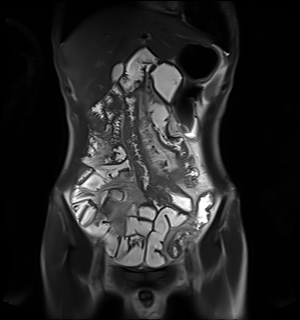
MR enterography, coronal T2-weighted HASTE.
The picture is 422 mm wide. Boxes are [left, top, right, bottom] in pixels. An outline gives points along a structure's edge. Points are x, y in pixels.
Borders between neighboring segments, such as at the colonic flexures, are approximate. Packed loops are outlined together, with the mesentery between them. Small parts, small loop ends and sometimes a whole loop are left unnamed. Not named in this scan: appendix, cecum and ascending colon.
Gastrointestinal tract on this slice:
- Stomach: outline 185,40 199,40 205,42 219,52 221,57 220,66 210,81 195,83 185,79 181,80 170,103 165,103 153,90 152,83 147,73 146,81 142,89 133,93 125,93 120,88 119,80 124,75 125,61 137,48 147,46 161,60 174,64 175,48 181,41
- Jejunum/ileum: outline 121,75 123,75 118,80 118,86 126,94 123,100 127,109 127,113 124,119 124,137 130,149 131,162 135,168 143,189 162,205 170,201 174,194 180,196 186,193 192,199 192,210 190,212 178,211 174,217 174,222 171,225 172,227 170,228 166,236 163,243 163,249 161,251 166,257 166,262 159,267 149,267 145,265 127,266 118,263 113,258 107,255 104,250 102,240 90,235 78,223 69,202 72,185 79,175 82,160 83,159 88,165 95,168 100,164 101,158 106,152 104,150 99,151 93,158 85,157 87,148 85,113 87,112 87,109 97,101 107,91 111,84 115,82, minus the area inside outline 116,178 119,178 125,183 135,181 136,185 142,192 143,196 145,198 145,201 141,203 137,203 133,201 131,202 122,217 114,218 112,216 114,206 116,204 120,204 128,200 128,190 124,187 110,187 101,191 98,203 94,201 94,198 96,196 96,192 99,191 105,185 110,183 113,179
- Transverse colon: outline 127,94 133,94 138,100 138,118 140,120 138,131 143,140 146,138 148,140 148,144 150,146 148,145 146,147 147,153 151,161 151,165 157,170 157,173 162,171 177,169 181,166 176,160 175,153 167,150 157,140 157,130 152,127 149,116 146,114 146,106 151,100 155,100 166,105 170,115 168,122 170,134 183,138 188,153 193,156 194,164 199,171 198,182 196,185 193,187 179,185 184,193 180,195 174,193 172,198 164,204 153,198 144,189 136,168 132,162 131,149 125,137 125,119 128,113 128,109 124,98; box [170, 81, 202, 143]
- Sigmoid colon: outline 208,190 212,191 213,193 213,201 208,209 209,219 207,223 200,230 196,230 195,232 184,236 179,242 181,245 180,256 175,259 170,258 167,253 168,245 174,235 179,230 189,227 195,220 194,206 196,200 201,194